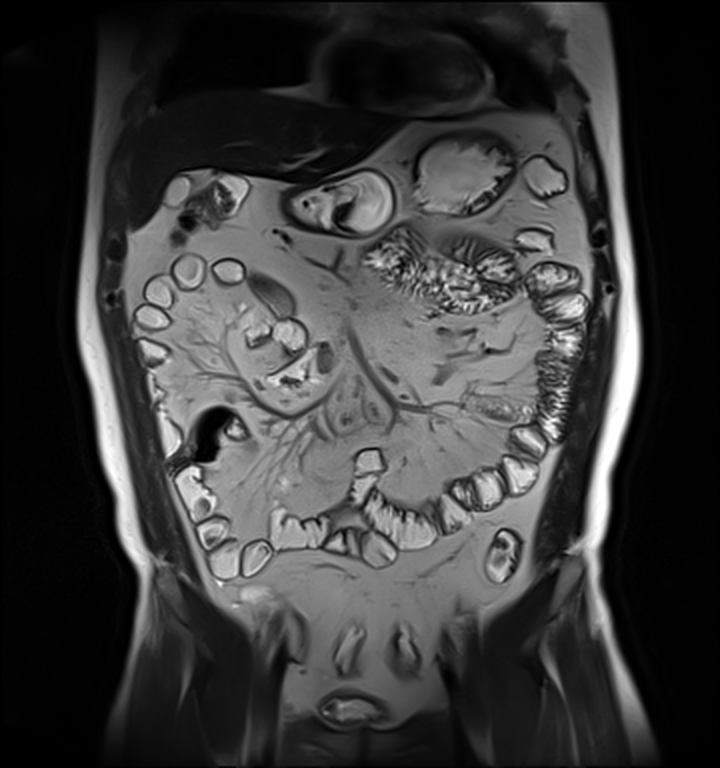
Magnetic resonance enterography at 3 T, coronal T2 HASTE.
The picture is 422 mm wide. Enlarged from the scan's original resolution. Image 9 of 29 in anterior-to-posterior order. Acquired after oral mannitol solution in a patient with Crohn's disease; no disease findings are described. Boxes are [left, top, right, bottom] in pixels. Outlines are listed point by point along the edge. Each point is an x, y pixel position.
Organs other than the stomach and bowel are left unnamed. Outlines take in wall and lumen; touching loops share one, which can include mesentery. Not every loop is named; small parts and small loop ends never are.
{"stomach": "box [278, 168, 395, 239]; box [410, 130, 517, 217]", "small intestine (jejunum and ileum)": "outline 398,224 409,224 421,236 424,256 441,258 444,246 452,238 471,234 515,252 522,272 544,260 571,264 581,272 581,289 589,298 587,331 583,357 573,376 571,407 561,443 541,460 539,479 525,495 510,497 493,511 476,513 465,527 440,537 427,549 402,551 395,563 383,569 319,549 300,549 274,553 253,577 218,583 208,571 192,522 160,453 148,378 132,321 134,308 142,303 144,282 150,276 165,274 176,256 191,252 208,264 231,256 243,262 250,274 257,272 275,278 295,296 297,315 309,330 309,341 327,342 335,354 333,369 319,383 306,383 299,393 284,395 268,387 264,383 266,374 284,363 282,348 275,341 259,349 244,345 234,306 248,288 245,283 220,287 209,273 199,289 175,292 175,303 169,310 171,325 153,334 171,348 171,359 155,370 155,379 167,394 165,407 171,419 187,432 204,408 225,404 245,420 251,432 247,441 222,439 217,457 203,464 205,483 217,496 217,511 229,518 231,535 242,544 266,537 274,504 285,506 298,518 309,518 341,504 354,475 352,458 360,448 368,446 379,448 387,462 377,487 392,502 417,508 428,498 441,494 446,482 493,466 506,451 506,436 512,424 484,415 478,407 480,398 497,396 514,406 531,404 536,399 536,366 532,358 544,347 548,326 532,309 530,300 516,295 473,315 428,315 419,301 388,289 375,271 358,263 364,246 373,244, minus the area inside outline 348,516 353,516 355,521 344,521 344,518", "transverse colon": "outline 226,172 241,174 251,184 241,207 215,229 200,225 183,243 174,243 172,232 182,202 214,176; box [512, 224, 555, 253]; box [518, 154, 567, 203]", "sigmoid colon": "outline 252,582 269,582 292,604 309,614 309,621 305,624 309,633 305,634 303,650 309,659 301,669 296,669 290,659 294,652 299,654 302,651 302,630 298,629 299,625 294,625 296,620 271,607 240,603 236,599 236,594; box [332, 626, 365, 679]; box [388, 620, 421, 679]; box [482, 526, 525, 585]"}